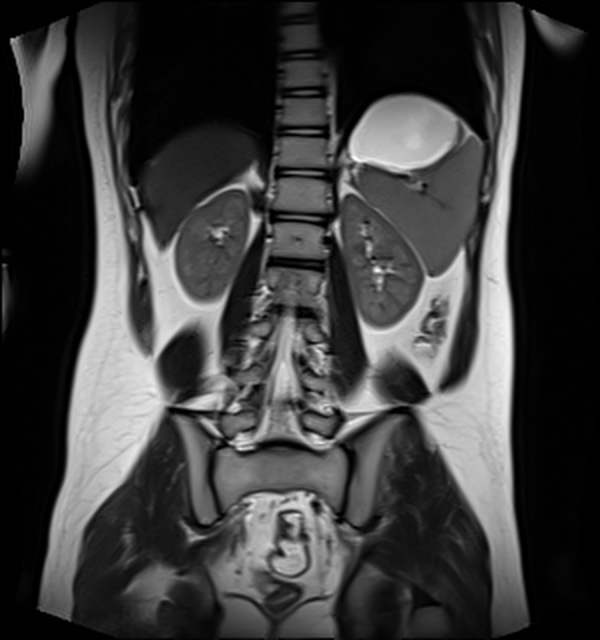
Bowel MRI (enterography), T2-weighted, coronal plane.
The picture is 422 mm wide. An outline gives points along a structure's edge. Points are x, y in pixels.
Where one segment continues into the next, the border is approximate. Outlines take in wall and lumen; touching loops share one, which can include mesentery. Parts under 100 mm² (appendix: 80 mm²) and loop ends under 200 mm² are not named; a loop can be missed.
The slice passes through the stomach to the left of the midline, the descending colon to the left of the midline, the sigmoid colon and the rectum.
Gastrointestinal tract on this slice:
- Stomach: outline (394, 92) (419, 92) (449, 104) (463, 120) (463, 141) (441, 161) (417, 171) (392, 173) (375, 165) (352, 161) (346, 153) (346, 140) (352, 126) (370, 102)
- Descending colon: outline (438, 294) (443, 294) (447, 300) (445, 335) (430, 355) (416, 351) (412, 342) (420, 333) (420, 322) (430, 307) (430, 300)
- Sigmoid colon: outline (282, 510) (299, 510) (303, 514) (305, 529) (309, 534) (307, 545) (274, 545) (276, 516)
- Rectum: outline (278, 544) (305, 544) (309, 548) (311, 565) (299, 577) (283, 578) (299, 584) (303, 595) (287, 611) (274, 615) (264, 605) (264, 596) (256, 585) (256, 574) (270, 571) (268, 554)